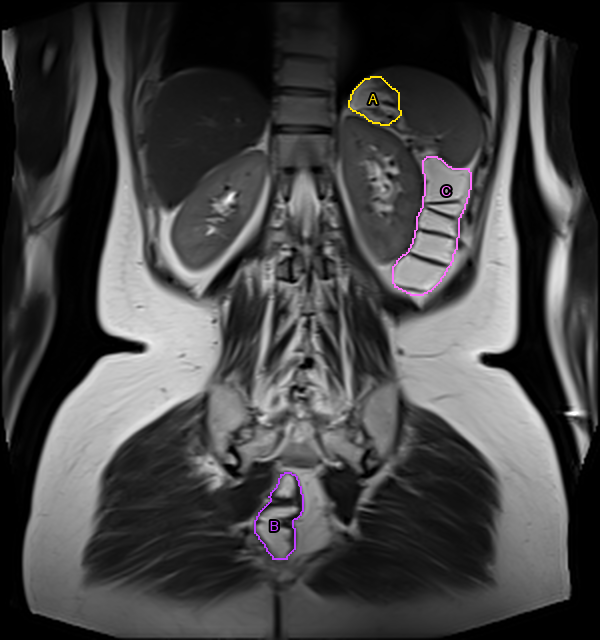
Coronal T2-weighted single-shot (HASTE) MR enterography, with regions outlined and lettered.
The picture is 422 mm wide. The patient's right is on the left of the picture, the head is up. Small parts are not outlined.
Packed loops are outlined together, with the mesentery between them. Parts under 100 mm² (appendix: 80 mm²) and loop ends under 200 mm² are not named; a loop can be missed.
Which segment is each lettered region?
A: stomach
B: rectum
C: descending colon